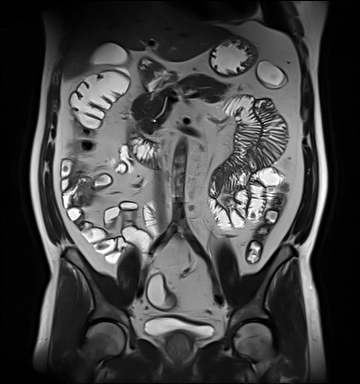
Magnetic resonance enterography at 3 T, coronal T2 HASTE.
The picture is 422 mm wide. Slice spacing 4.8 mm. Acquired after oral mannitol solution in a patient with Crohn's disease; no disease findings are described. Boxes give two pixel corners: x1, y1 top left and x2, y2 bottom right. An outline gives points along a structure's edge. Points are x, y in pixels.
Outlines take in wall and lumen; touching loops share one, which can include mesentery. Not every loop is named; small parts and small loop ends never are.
Seen on this image: the stomach on both sides of the midline, the duodenum, the small intestine on both sides of the midline, the cecum to the right of the midline, the ascending colon to the right of the midline, the descending colon to the left of the midline and the sigmoid colon on both sides of the midline.
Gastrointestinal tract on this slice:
- Stomach: outline 141,57 150,57 161,65 156,69 153,69 151,74 143,75 137,70 137,63; box x1=208 y1=35 x2=257 y2=76
- Duodenum: outline 128,125 130,125 137,132 140,132 147,139 156,141 155,142 158,145 159,152 159,169 155,170 142,164 130,151 126,143 126,130; outline 162,65 169,71 174,71 177,76 177,80 166,83 157,88 154,92 147,92 143,85 143,76 151,75 153,70 156,70
- Small intestine: outline 124,200 136,202 138,207 136,210 134,225 149,233 150,231 147,229 143,222 144,216 141,209 144,203 148,201 152,202 154,206 155,211 153,215 157,221 159,234 156,237 151,237 150,241 147,243 146,253 150,257 155,254 156,257 152,262 144,265 142,270 139,247 131,243 129,247 120,255 117,262 109,263 105,260 103,254 94,250 94,244 89,243 85,239 74,223 68,219 66,213 67,209 71,207 81,208 83,210 85,220 91,222 95,227 103,228 105,232 108,234 107,239 113,238 122,235 119,232 122,226 121,214 115,219 104,223 103,212 109,206 116,206 120,201; box x1=89 y1=171 x2=114 y2=191; box x1=113 y1=144 x2=133 y2=173; box x1=206 y1=93 x2=289 y2=232
- Cecum: outline 84,174 90,176 88,186 92,191 95,192 95,198 92,201 91,205 83,205 80,207 71,206 68,208 63,207 61,197 62,192 68,186 75,185
- Ascending colon: outline 71,155 75,157 76,161 84,165 83,173 72,185 68,185 62,191 60,189 60,161 62,158 68,158; outline 109,69 117,69 127,75 130,79 129,89 121,98 114,102 110,109 106,111 102,126 94,130 94,147 88,151 75,153 73,150 75,130 73,128 73,117 68,111 68,96 87,74 98,73
- Descending colon: box x1=254 y1=60 x2=288 y2=89; outline 285,182 289,183 289,190 285,193 287,198 286,205 280,214 279,220 277,220 273,227 270,227 264,221 264,214 269,208 272,199 274,199 280,191 281,183
- Sigmoid colon: box x1=146 y1=272 x2=177 y2=311; outline 260,224 265,224 269,227 270,231 263,244 261,257 256,264 247,264 244,248 255,233 255,229